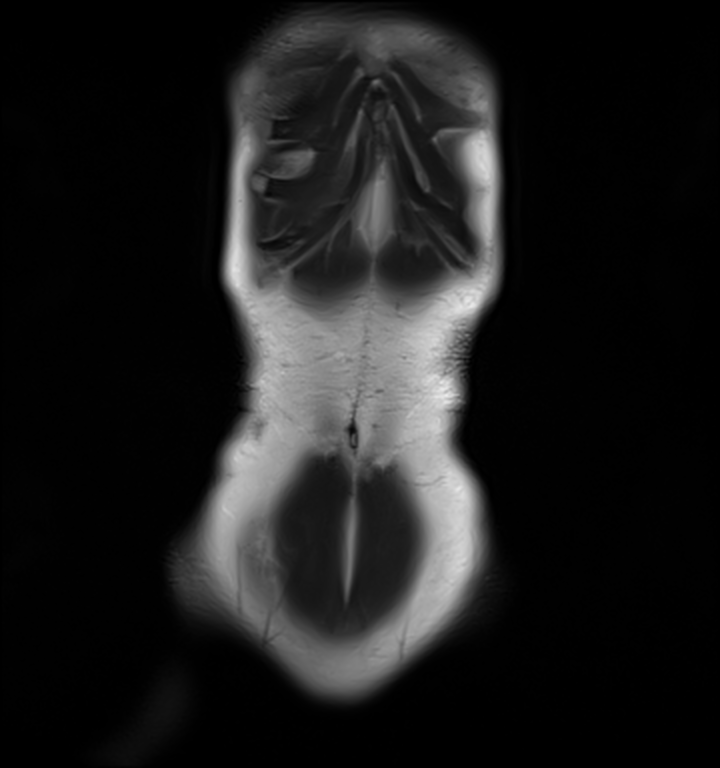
Magnetic resonance enterography at 3 T, coronal T2 HASTE.
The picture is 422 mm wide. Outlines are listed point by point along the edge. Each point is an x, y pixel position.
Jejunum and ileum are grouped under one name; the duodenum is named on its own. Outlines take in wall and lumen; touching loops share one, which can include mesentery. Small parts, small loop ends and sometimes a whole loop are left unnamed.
None of the segments from stomach to rectum is seen here.